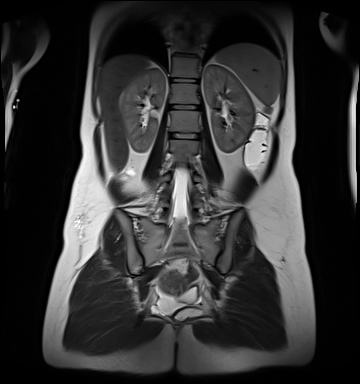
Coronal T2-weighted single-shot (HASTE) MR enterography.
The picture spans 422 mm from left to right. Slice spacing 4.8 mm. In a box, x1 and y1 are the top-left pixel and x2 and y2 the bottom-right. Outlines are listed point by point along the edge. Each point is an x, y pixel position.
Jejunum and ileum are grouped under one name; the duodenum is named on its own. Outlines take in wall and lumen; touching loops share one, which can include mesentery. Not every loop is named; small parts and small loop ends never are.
The descending colon lies at outline 266,105 270,106 273,110 273,115 269,121 267,149 264,154 263,162 257,170 252,171 243,164 242,150 253,128 256,108 259,107 261,109.
The sigmoid colon lies at box x1=187 y1=265 x2=197 y2=281.
The rectum lies at outline 196,283 199,288 200,297 191,305 200,308 202,312 196,316 187,317 189,319 184,321 180,322 173,320 171,318 172,313 174,313 181,307 185,306 183,301 178,301 176,299 176,295 188,286.